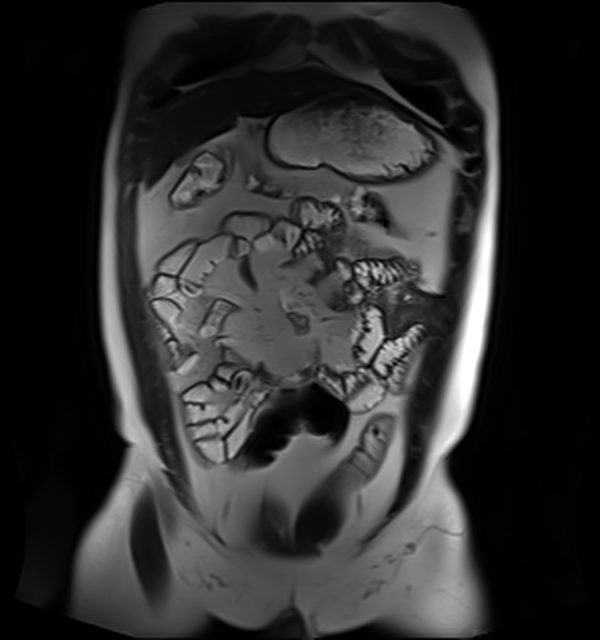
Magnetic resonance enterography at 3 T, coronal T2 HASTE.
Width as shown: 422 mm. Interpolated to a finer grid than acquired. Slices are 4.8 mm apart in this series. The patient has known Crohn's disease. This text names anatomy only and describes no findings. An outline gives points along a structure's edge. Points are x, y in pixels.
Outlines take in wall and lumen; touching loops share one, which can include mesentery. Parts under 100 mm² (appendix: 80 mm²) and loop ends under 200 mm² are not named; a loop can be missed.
This slice shows the stomach, the small bowel on both sides of the midline, the transverse colon on both sides of the midline and the sigmoid colon on both sides of the midline.
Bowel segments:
- Stomach: outline 330,98 351,98 360,104 383,106 417,124 435,138 439,146 437,161 411,179 381,185 352,181 327,167 284,169 272,163 264,151 264,134 270,120 286,110
- Small bowel: outline 300,196 311,196 337,206 343,214 343,223 359,230 372,248 393,246 404,258 419,262 423,278 419,287 431,294 425,333 411,352 401,391 388,393 373,409 365,413 350,413 341,401 317,387 298,385 283,395 272,393 257,410 255,429 237,461 216,463 213,467 198,465 190,459 186,449 178,394 210,377 222,361 220,350 211,339 198,337 198,326 206,312 197,299 188,299 183,304 179,321 173,326 173,333 182,344 189,344 199,354 199,361 185,375 168,371 168,352 156,329 156,318 148,305 146,288 156,273 156,262 184,240 205,240 215,236 220,231 222,220 232,212 263,212 272,218 287,216 292,200, minus the area inside outline 276,244 289,250 289,259 283,262 284,266 291,266 312,252 317,254 319,265 307,280 312,286 326,278 339,284 339,291 333,292 327,305 334,312 355,312 349,330 351,357 355,360 353,369 340,371 322,363 322,346 316,339 313,342 315,359 298,369 287,380 287,385 280,387 280,380 261,363 255,369 246,365 234,349 234,338 222,333 226,320 240,306 219,295 206,295 206,280 222,262 237,260 241,281 250,290 257,290 250,254 254,250 265,252, outline 338,252 343,252 344,254 347,254 348,256 355,256 356,258 359,258 359,259 354,259 353,261 350,261 347,257 342,257 341,255 338,255 337,257 334,257 and outline 210,392 218,394 231,392 235,397 231,403 214,403 208,397; outline 280,292 283,294 283,303 290,312 299,312 309,318 309,331 305,335 298,335 294,331 286,314 280,309
- Transverse colon: outline 238,136 249,138 251,145 259,152 263,173 270,178 283,180 294,176 329,176 341,182 348,190 354,186 363,186 381,194 387,200 393,219 411,232 409,237 402,239 397,235 390,235 377,223 354,221 343,205 334,205 327,197 322,197 315,191 298,191 295,197 289,199 270,199 259,193 250,193 244,189 244,174 240,169 239,157 233,158 233,171 217,193 204,197 195,207 174,209 168,203 168,192 188,167 190,160 200,150 215,150 216,142 225,144
- Sigmoid colon: outline 296,388 321,390 347,408 349,427 341,443 333,451 326,451 324,448 332,440 327,435 308,433 300,423 299,431 289,436 287,445 275,452 279,456 275,463 263,469 230,471 228,464 240,459 246,442 256,429 258,418 280,396; outline 382,412 395,416 395,433 379,471 357,489 342,489 334,485 330,481 332,472 358,443 364,424 374,414